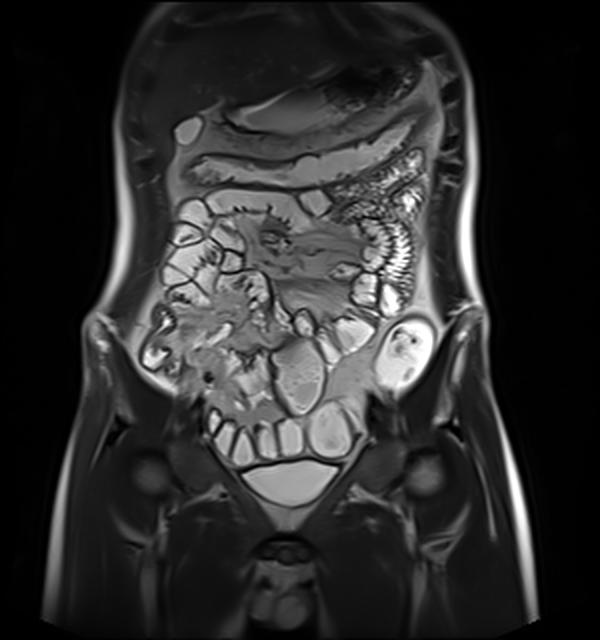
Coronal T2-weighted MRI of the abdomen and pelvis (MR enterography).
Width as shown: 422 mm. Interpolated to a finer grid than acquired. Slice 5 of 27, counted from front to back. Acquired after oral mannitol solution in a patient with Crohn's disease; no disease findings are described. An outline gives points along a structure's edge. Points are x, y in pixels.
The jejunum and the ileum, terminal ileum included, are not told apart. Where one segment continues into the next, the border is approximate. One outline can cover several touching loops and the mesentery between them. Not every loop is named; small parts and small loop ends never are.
The slice passes through the stomach on both sides, the small intestine on both sides, the transverse colon on both sides, the descending colon on the left side and the sigmoid colon.
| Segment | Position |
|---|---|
| stomach | outline (368, 52) (401, 54) (415, 60) (421, 68) (421, 77) (413, 91) (396, 99) (395, 103) (384, 103) (366, 111) (363, 117) (347, 125) (328, 127) (323, 131) (242, 133) (222, 117) (224, 106) (257, 102) (300, 84) (309, 86) (314, 80) (339, 70) (350, 58) |
| small intestine | outline (406, 144) (419, 144) (425, 150) (425, 203) (413, 226) (415, 291) (411, 303) (399, 315) (382, 319) (377, 333) (365, 347) (342, 357) (333, 367) (328, 367) (313, 337) (288, 335) (274, 341) (269, 354) (273, 370) (269, 387) (273, 399) (262, 401) (253, 409) (238, 409) (236, 402) (243, 402) (244, 396) (224, 373) (218, 350) (203, 345) (194, 349) (192, 346) (206, 332) (216, 329) (222, 319) (220, 312) (225, 312) (225, 317) (235, 324) (227, 340) (230, 346) (249, 350) (254, 344) (265, 344) (266, 340) (250, 323) (246, 300) (239, 295) (220, 295) (213, 309) (174, 307) (177, 327) (163, 338) (163, 343) (187, 364) (183, 391) (172, 395) (154, 383) (138, 363) (138, 350) (150, 329) (152, 306) (164, 299) (158, 272) (164, 263) (168, 234) (182, 200) (199, 198) (216, 186) (290, 194) (308, 188) (323, 188) (369, 174) (374, 168) (383, 166), not counting the area inside outline (268, 218) (271, 218) (272, 220) (275, 220) (276, 222) (279, 222) (279, 223) (262, 223) (262, 222) (265, 222) and outline (314, 220) (343, 224) (354, 238) (365, 240) (359, 261) (342, 259) (327, 270) (332, 280) (347, 284) (347, 301) (353, 309) (323, 319) (316, 319) (307, 307) (286, 307) (270, 276) (246, 263) (248, 242) (242, 233) (246, 222) (261, 224) (259, 243) (268, 250) (281, 252) (290, 245) (288, 234) (307, 232); outline (210, 406) (219, 408) (226, 418) (233, 418) (242, 426) (251, 426) (258, 420) (275, 422) (284, 416) (295, 418) (303, 428) (305, 449) (297, 455) (260, 459) (238, 467) (220, 455) (204, 433) (204, 416) |
| transverse colon | outline (414, 104) (431, 108) (431, 117) (425, 127) (383, 165) (359, 177) (293, 193) (235, 185) (194, 185) (182, 177) (184, 164) (204, 152) (251, 156) (260, 160) (283, 160) (302, 152) (321, 152) (375, 132) |
| descending colon | outline (408, 314) (427, 314) (437, 328) (437, 343) (425, 362) (425, 369) (413, 380) (411, 389) (403, 397) (388, 399) (374, 381) (372, 356) (376, 344) (392, 327) (394, 320) |
| sigmoid colon | outline (288, 336) (315, 340) (327, 362) (327, 381) (321, 401) (339, 402) (355, 414) (359, 437) (351, 453) (341, 459) (316, 455) (304, 439) (308, 418) (288, 417) (272, 393) (270, 382) (274, 370) (270, 354) |